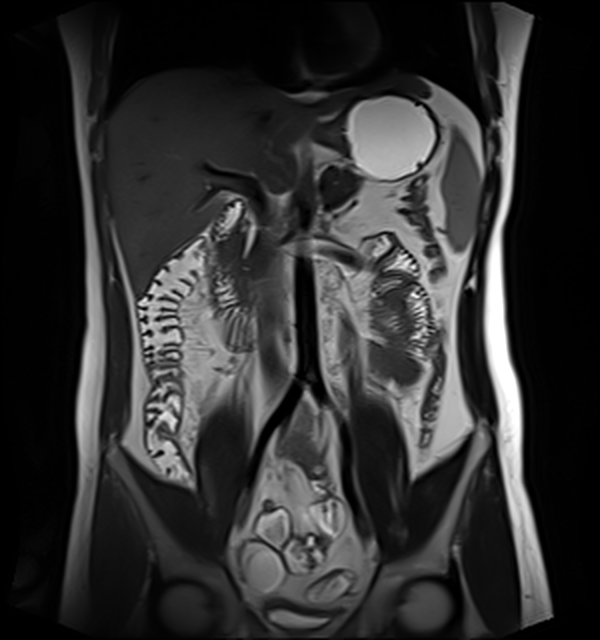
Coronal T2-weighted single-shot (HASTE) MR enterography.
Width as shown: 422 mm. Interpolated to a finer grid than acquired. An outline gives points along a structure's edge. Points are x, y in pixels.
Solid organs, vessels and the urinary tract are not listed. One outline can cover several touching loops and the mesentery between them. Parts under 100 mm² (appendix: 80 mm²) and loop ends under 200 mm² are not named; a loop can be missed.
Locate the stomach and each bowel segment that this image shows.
This slice shows the stomach on the left side, the duodenum on the right side, the jejunum/ileum on both sides, the cecum on the right side, the ascending colon on the right side, the descending colon on the left side and the sigmoid colon.
The stomach is seen at outline (384, 92) (405, 94) (423, 102) (431, 108) (439, 124) (439, 143) (427, 165) (393, 183) (372, 181) (358, 175) (350, 165) (342, 135) (342, 114) (346, 108) (364, 96).
The duodenum occupies outline (232, 198) (241, 198) (245, 202) (245, 213) (241, 229) (219, 244) (217, 259) (231, 270) (239, 297) (255, 306) (257, 337) (253, 349) (243, 353) (232, 353) (222, 343) (220, 324) (214, 319) (210, 299) (206, 244) (198, 237).
The jejunum/ileum appears in 2 parts: outline (294, 432) (305, 434) (321, 452) (335, 486) (335, 495) (345, 504) (345, 525) (331, 542) (325, 561) (311, 573) (288, 573) (279, 585) (258, 591) (246, 583) (236, 563) (236, 552) (242, 542) (254, 537) (252, 524) (262, 509) (262, 502) (273, 500) (278, 506) (287, 508) (293, 523) (299, 526) (308, 506) (318, 499) (302, 468) (280, 453) (286, 438); outline (384, 230) (395, 232) (419, 262) (419, 283) (429, 294) (431, 313) (439, 324) (433, 357) (423, 364) (419, 381) (405, 389) (400, 389) (391, 379) (378, 381) (368, 367) (368, 342) (373, 340) (383, 344) (386, 340) (370, 327) (368, 304) (374, 272) (362, 249) (362, 238).
Cecum: outline (148, 424) (155, 424) (162, 432) (173, 434) (183, 456) (181, 469) (166, 475) (152, 463) (144, 447) (144, 426).
The ascending colon occupies outline (196, 238) (205, 244) (207, 269) (177, 310) (185, 334) (179, 348) (185, 405) (177, 433) (168, 433) (155, 423) (144, 425) (142, 406) (150, 391) (150, 382) (142, 361) (134, 302) (146, 291) (162, 264).
The descending colon appears in 2 parts: outline (420, 174) (429, 176) (425, 184) (425, 203) (429, 208) (427, 215) (447, 266) (445, 275) (437, 283) (428, 279) (432, 262) (422, 251) (426, 242) (405, 217) (394, 213) (396, 198) (404, 193) (404, 184); outline (442, 326) (447, 332) (443, 342) (445, 381) (439, 398) (437, 417) (431, 424) (431, 447) (427, 453) (420, 455) (416, 449) (422, 427) (420, 404) (426, 384) (434, 371) (432, 360) (436, 353) (438, 330).
Sigmoid colon: outline (338, 568) (355, 572) (357, 585) (353, 591) (345, 599) (325, 605) (312, 605) (306, 601) (308, 584) (321, 578) (324, 575) (322, 572).